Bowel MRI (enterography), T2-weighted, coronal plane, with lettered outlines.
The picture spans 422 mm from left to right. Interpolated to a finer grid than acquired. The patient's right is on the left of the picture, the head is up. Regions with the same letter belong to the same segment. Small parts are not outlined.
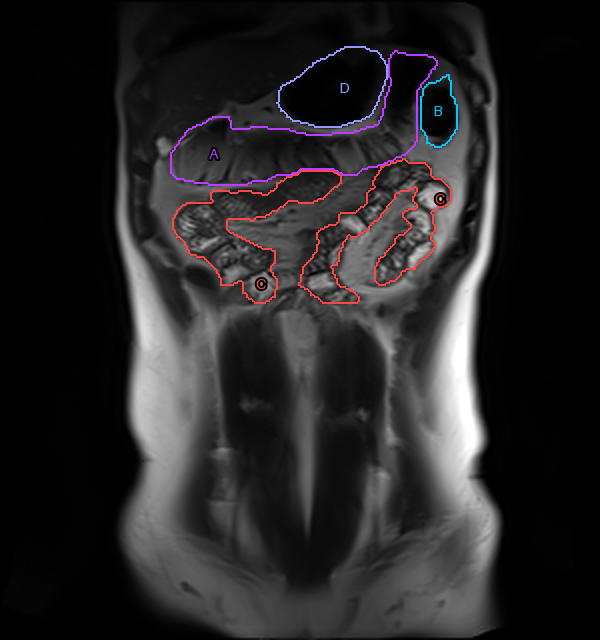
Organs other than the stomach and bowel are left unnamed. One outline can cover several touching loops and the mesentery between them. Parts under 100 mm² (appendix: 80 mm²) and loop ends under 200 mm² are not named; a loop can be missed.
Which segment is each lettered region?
A: transverse colon
B: descending colon
C: small intestine
D: stomach